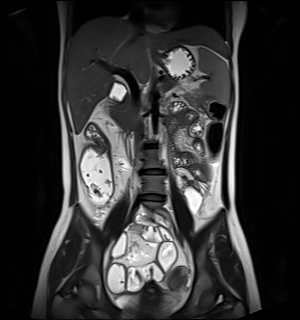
Coronal T2-weighted MRI of the abdomen and pelvis (MR enterography).
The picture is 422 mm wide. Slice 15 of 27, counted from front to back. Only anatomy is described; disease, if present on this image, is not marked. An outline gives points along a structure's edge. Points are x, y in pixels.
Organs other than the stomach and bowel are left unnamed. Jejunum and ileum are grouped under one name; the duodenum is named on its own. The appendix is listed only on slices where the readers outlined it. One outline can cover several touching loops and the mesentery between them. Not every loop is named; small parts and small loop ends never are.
Seen on this image: the stomach, the duodenum on the patient's right, the small intestine (jejunum and ileum) on both sides of the midline, the cecum on the patient's right, the ascending colon on the patient's right, the transverse colon on the patient's right, the descending colon on the patient's left and the sigmoid colon on the patient's left.
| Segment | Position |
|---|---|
| stomach | outline 178,45 181,45 190,51 195,60 195,68 192,73 184,78 173,79 160,64 159,58 166,51 |
| duodenum | outline 116,80 125,85 127,89 127,94 123,101 116,103 112,109 108,111 105,109 105,106 109,100 108,93 112,83; outline 123,130 134,131 133,158 132,159 129,157 124,141 122,138 122,131 |
| small intestine (jejunum and ileum) | outline 138,214 143,214 141,219 146,225 154,225 156,221 160,218 167,222 168,229 177,251 177,256 172,265 165,272 164,278 161,281 157,282 150,279 136,291 127,290 121,293 113,293 106,284 106,270 110,264 122,264 126,268 130,266 141,267 156,259 156,251 158,250 159,246 155,242 147,242 141,237 141,226 135,222 135,217; outline 130,225 132,225 132,226 126,230 127,242 125,253 118,258 112,257 110,254 112,246 125,229; outline 194,90 199,90 210,98 210,102 206,109 209,119 204,126 202,137 205,151 204,159 209,168 210,179 208,182 208,189 203,195 202,202 195,213 190,210 187,200 177,184 168,149 170,143 172,142 182,151 189,150 193,139 187,134 184,128 179,128 172,133 168,132 168,113 164,110 163,105 163,102 168,96 174,94 178,96 179,100 184,101 183,95 188,92 191,93 |
| cecum | outline 102,206 105,206 105,213 100,219 97,219 95,218 95,209 96,207 |
| ascending colon | outline 102,134 108,139 110,143 114,192 108,203 105,205 93,206 88,199 87,188 79,175 78,164 82,150 87,145 93,144 94,140 99,138 |
| transverse colon | outline 90,121 97,124 102,130 100,136 93,140 88,140 84,136 84,128 |
| descending colon | outline 214,101 226,107 225,114 220,121 222,124 222,142 219,153 215,158 211,157 207,150 207,130 211,122 207,109 |
| sigmoid colon | outline 179,265 183,265 187,268 187,281 179,290 171,290 167,285 167,280 170,272 |